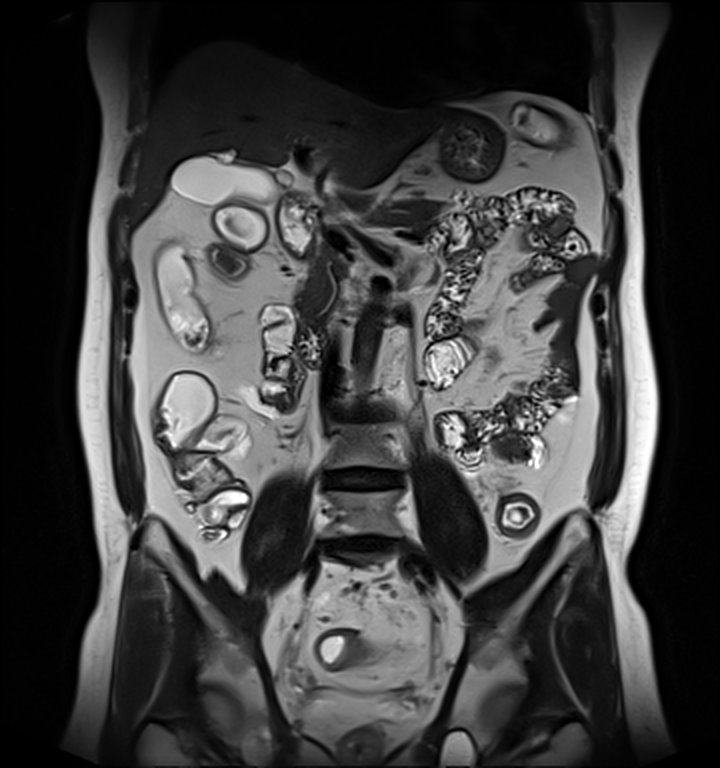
Coronal T2-weighted MRI of the abdomen and pelvis (MR enterography).
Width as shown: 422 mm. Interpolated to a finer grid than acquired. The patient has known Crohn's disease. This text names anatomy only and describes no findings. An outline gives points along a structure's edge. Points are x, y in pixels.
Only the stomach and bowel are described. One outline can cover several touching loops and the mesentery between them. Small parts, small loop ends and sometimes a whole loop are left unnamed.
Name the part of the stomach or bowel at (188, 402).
Ascending colon.
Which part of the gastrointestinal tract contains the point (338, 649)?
Sigmoid colon.
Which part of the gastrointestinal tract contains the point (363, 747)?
Rectum.
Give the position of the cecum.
Outline (162, 450) (209, 454) (229, 470) (231, 479) (194, 509) (198, 504) (190, 501) (191, 493) (174, 483).
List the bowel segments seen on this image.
Seen on this image: the stomach on the patient's left, the duodenum on the patient's right, the small intestine on both sides of the midline, the cecum on the patient's right, the ascending colon on the patient's right, the transverse colon on both sides of the midline, the descending colon on the patient's left, the sigmoid colon and the rectum.